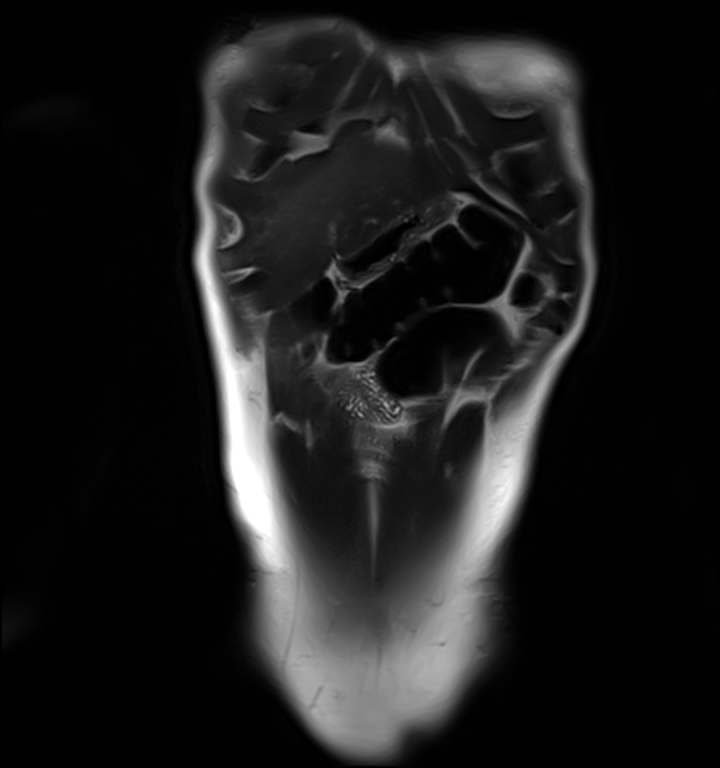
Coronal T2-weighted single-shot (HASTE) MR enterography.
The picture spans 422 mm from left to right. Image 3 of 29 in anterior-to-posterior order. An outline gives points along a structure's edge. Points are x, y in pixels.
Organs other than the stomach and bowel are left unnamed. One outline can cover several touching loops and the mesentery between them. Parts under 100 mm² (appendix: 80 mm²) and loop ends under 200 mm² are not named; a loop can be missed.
The stomach occupies outline (434, 198) (451, 200) (449, 215) (431, 229) (410, 237) (395, 261) (361, 281) (348, 279) (338, 269) (340, 254) (363, 248) (402, 214).
Small intestine (jejunum and ileum): outline (318, 368) (349, 370) (354, 374) (375, 370) (381, 387) (401, 402) (403, 413) (393, 423) (373, 427) (350, 419) (340, 409) (338, 400) (314, 381) (312, 374).
The transverse colon occupies outline (468, 204) (483, 206) (515, 222) (523, 232) (519, 261) (499, 297) (489, 303) (426, 307) (402, 323) (381, 349) (359, 363) (330, 363) (324, 357) (322, 341) (303, 371) (287, 379) (270, 377) (268, 338) (270, 322) (278, 308) (291, 304) (320, 278) (331, 280) (337, 292) (335, 303) (341, 304) (352, 290) (363, 288) (401, 262) (412, 246) (427, 240) (446, 224) (457, 226) (458, 214).
The descending colon lies at outline (534, 256) (543, 258) (547, 264) (541, 295) (535, 303) (518, 307) (510, 299) (510, 290) (520, 277) (524, 264).
Sigmoid colon: outline (432, 306) (483, 306) (495, 312) (509, 332) (511, 359) (503, 371) (483, 381) (456, 385) (441, 393) (394, 395) (376, 373) (376, 358) (382, 346) (410, 318).